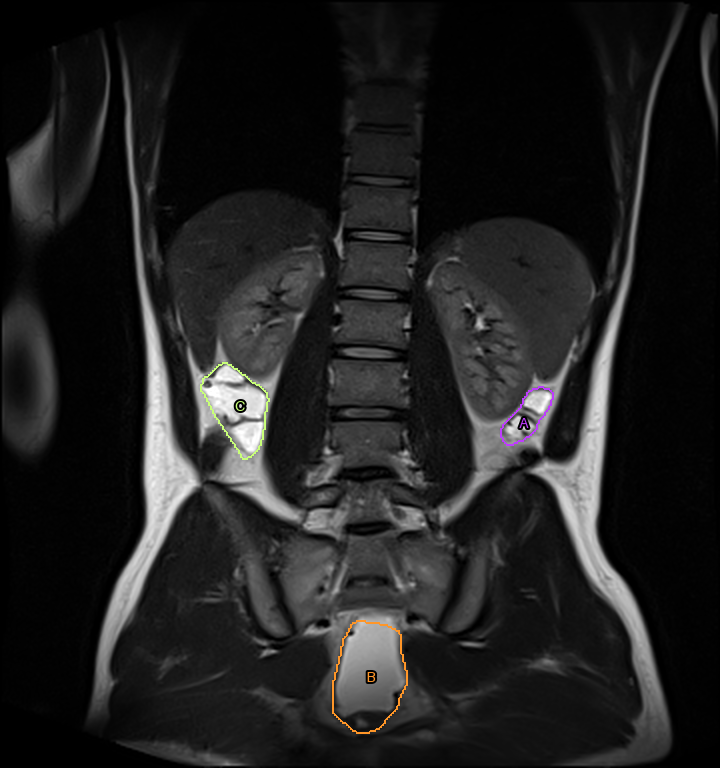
MR enterography, coronal T2-weighted HASTE, with regions outlined and lettered.
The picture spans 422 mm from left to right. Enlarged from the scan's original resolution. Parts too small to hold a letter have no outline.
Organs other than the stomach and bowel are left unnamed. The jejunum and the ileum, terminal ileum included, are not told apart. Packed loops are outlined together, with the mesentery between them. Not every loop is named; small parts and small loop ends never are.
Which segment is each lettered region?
A: descending colon
B: rectum
C: ascending colon